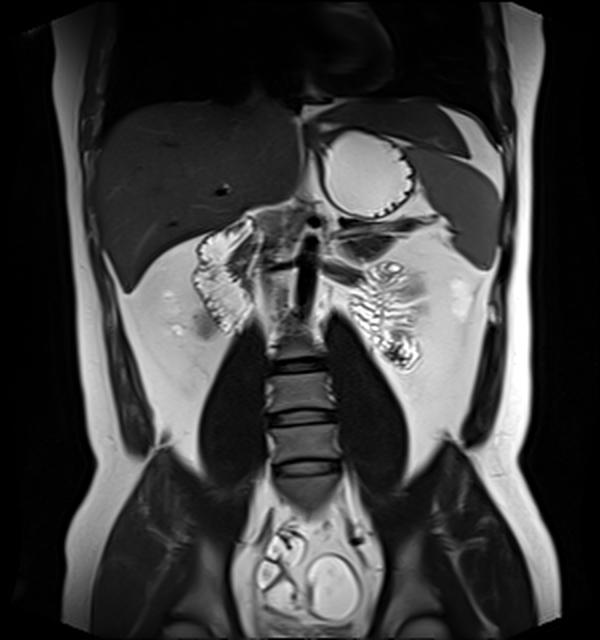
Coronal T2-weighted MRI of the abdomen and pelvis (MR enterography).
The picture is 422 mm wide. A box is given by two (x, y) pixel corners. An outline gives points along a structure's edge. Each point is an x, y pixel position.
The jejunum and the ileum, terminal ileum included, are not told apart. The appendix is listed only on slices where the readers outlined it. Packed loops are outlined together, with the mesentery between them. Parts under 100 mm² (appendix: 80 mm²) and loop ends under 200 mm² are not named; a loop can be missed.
This slice shows the stomach, the duodenum to the right of the midline, the small bowel on both sides of the midline, the descending colon to the left of the midline and the rectum.
{"stomach": "box (316, 128)-(415, 221)", "duodenum": "box (192, 216)-(255, 333)", "small bowel": "box (254, 518)-(307, 615); box (348, 260)-(421, 371)", "descending colon": "box (452, 278)-(473, 319)", "rectum": "box (306, 552)-(361, 621)"}